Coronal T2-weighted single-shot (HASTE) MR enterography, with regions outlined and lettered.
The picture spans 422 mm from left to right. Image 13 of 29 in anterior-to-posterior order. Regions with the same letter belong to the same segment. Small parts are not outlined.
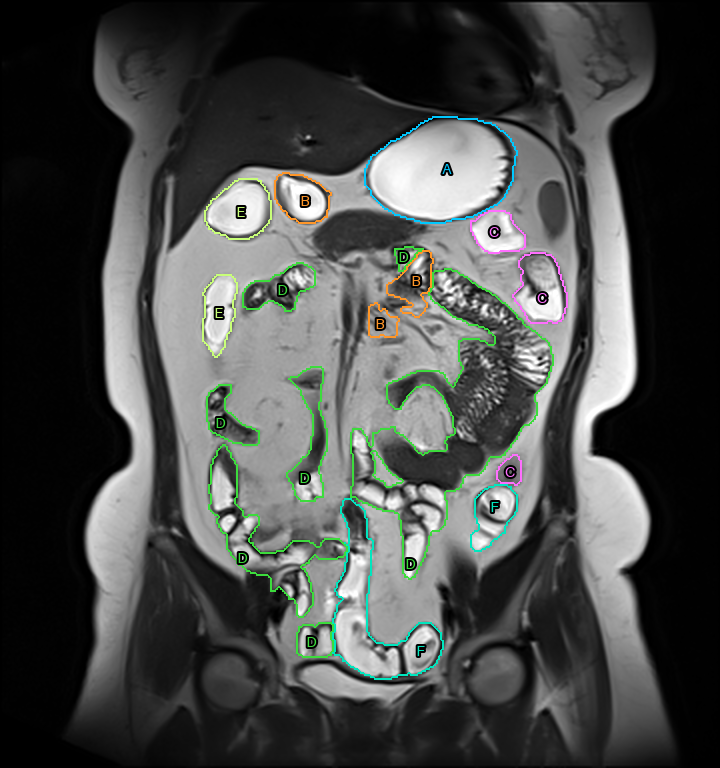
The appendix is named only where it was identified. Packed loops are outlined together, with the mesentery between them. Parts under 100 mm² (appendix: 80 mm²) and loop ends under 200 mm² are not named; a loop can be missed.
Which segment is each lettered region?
A: stomach
B: duodenum
C: descending colon
D: small intestine
E: transverse colon
F: sigmoid colon